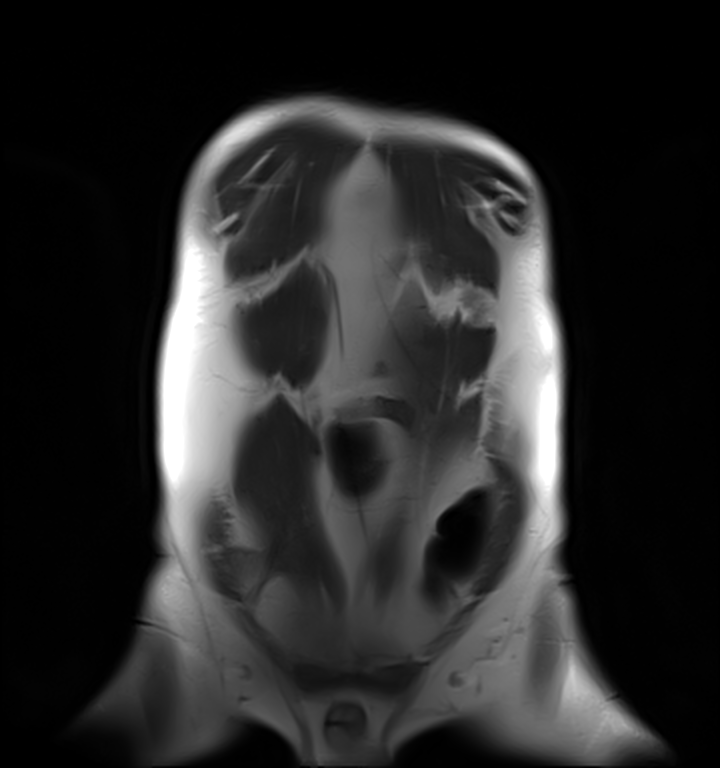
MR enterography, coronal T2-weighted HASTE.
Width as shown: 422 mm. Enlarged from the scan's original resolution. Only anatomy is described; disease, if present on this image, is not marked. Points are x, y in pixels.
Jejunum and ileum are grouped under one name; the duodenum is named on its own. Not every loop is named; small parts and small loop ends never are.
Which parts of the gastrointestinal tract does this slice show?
Seen on this image: the small intestine, the descending colon on the patient's left and the sigmoid colon.
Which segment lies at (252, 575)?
Small intestine.
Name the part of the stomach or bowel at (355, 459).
Sigmoid colon.
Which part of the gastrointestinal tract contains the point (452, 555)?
Descending colon.